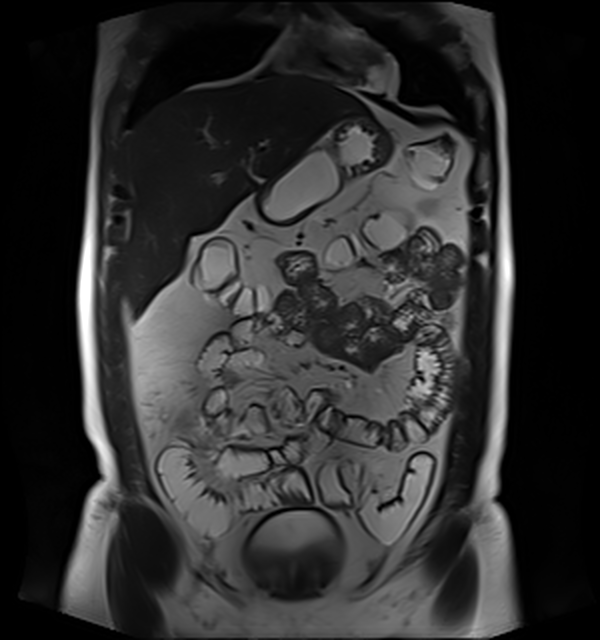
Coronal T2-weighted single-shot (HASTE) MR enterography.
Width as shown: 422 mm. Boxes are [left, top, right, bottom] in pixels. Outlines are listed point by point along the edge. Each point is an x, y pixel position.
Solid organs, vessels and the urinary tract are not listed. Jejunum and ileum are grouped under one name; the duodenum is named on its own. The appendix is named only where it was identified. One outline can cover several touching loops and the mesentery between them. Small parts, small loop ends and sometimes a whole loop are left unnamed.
Seen on this image: the stomach, the small bowel on both sides, the transverse colon on both sides and the sigmoid colon.
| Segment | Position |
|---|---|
| stomach | outline 358,114 373,114 391,134 395,144 391,159 383,167 348,179 333,199 289,227 262,221 254,207 256,192 306,150 329,144 334,130 |
| small bowel | outline 420,226 433,228 442,242 457,244 465,256 461,287 455,303 449,308 451,323 447,328 455,356 451,386 453,407 439,429 427,441 412,443 397,453 383,447 368,449 336,439 325,449 308,455 301,464 313,490 311,503 290,503 269,511 238,515 219,537 204,537 192,529 162,491 154,471 156,456 174,438 181,436 193,442 197,473 208,486 222,494 233,494 238,482 222,479 214,471 212,458 226,444 269,448 281,444 288,434 297,432 276,419 272,411 278,392 284,386 293,388 300,398 312,388 329,388 335,394 335,407 342,412 387,422 406,407 404,396 414,375 416,351 414,342 410,341 399,353 384,359 368,373 343,359 318,351 311,341 306,341 301,347 290,347 267,331 260,331 253,338 253,345 265,354 265,359 259,367 242,367 237,372 237,383 229,390 229,407 241,414 252,402 261,404 269,420 269,429 251,439 222,439 200,423 202,402 214,385 207,375 196,369 196,358 206,340 220,330 227,330 236,318 257,316 272,309 276,296 288,287 274,263 274,258 286,250 313,252 319,268 317,277 333,290 342,304 360,296 375,296 394,308 399,306 412,288 424,284 408,277 401,283 386,285 380,254 399,248 |
| transverse colon | outline 212,236 225,236 235,244 239,279 246,286 253,288 263,284 271,290 273,303 269,311 236,317 213,297 190,285 188,272 198,248; outline 382,210 389,210 405,220 409,237 391,251 380,253 368,249 353,265 332,269 324,261 326,246 340,234 357,234 370,214; box [404, 132, 457, 191] |
| sigmoid colon | outline 418,450 431,452 437,458 437,469 421,511 395,545 386,547 372,539 358,523 353,509 328,509 320,503 314,476 324,462 348,456 359,458 371,472 381,499 389,500 398,491 408,456, minus the area inside outline 346,470 351,470 351,473 357,482 359,495 361,496 361,503 359,505 352,503 352,500 350,499 352,494 346,483 346,478 342,473 |